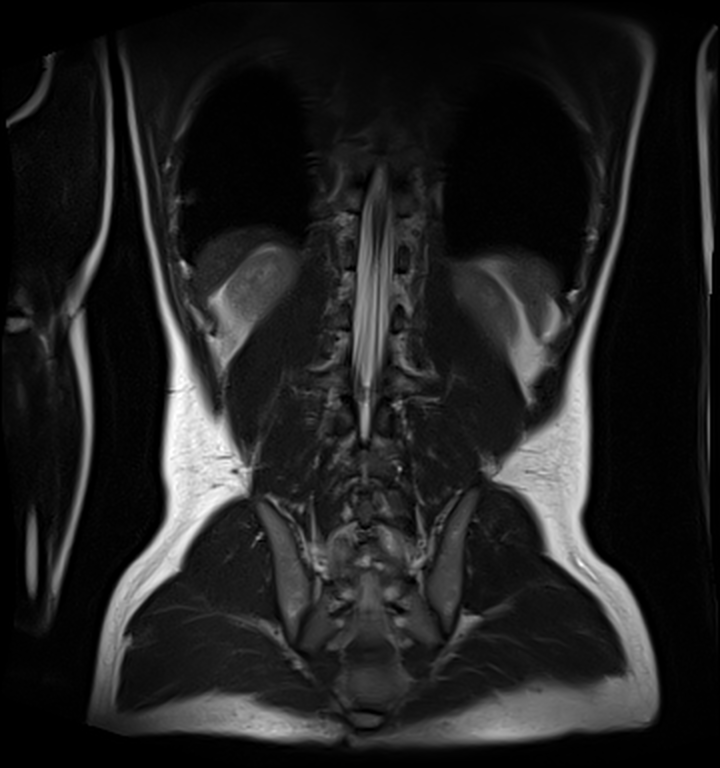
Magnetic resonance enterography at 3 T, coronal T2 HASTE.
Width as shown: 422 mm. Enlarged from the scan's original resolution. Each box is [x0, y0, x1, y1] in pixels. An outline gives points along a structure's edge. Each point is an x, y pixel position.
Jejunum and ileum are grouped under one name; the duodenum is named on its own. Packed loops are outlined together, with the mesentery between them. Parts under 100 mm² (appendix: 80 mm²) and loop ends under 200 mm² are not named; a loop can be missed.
None of the segments from stomach to rectum is seen here.